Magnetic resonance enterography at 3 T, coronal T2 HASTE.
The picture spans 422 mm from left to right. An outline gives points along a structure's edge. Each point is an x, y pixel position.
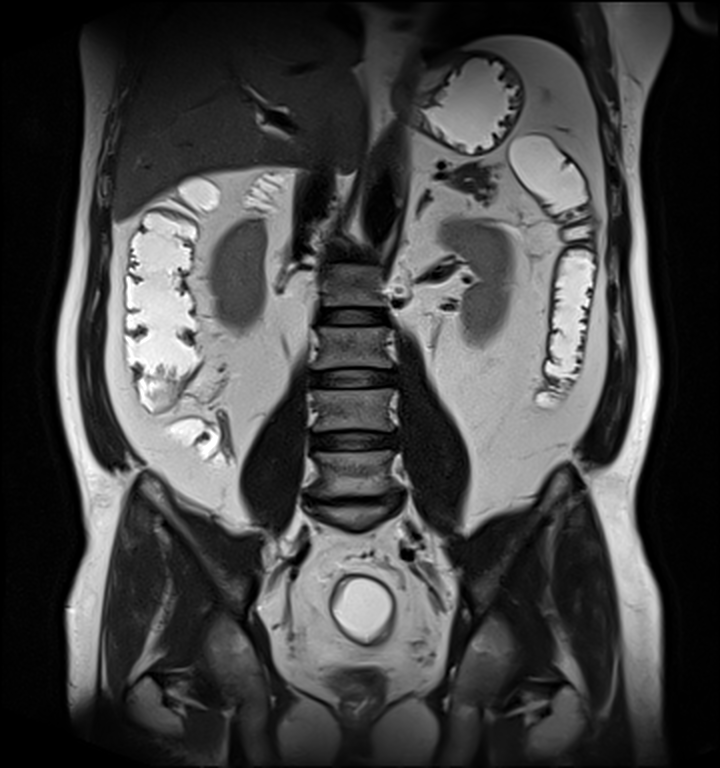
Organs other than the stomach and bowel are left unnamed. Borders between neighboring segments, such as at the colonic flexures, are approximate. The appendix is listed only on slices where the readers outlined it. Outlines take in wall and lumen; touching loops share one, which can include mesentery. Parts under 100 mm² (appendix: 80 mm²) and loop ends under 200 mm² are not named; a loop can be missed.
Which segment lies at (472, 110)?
Stomach.
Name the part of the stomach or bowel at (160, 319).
Ascending colon.
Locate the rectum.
Outline (344, 666) (381, 668) (385, 674) (387, 697) (381, 709) (361, 725) (346, 721) (340, 709) (340, 696) (334, 695) (324, 685) (324, 678) (330, 670).
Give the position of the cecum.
Outline (130, 372) (140, 376) (167, 376) (185, 387) (179, 390) (179, 397) (169, 411) (152, 415) (138, 403) (130, 383).
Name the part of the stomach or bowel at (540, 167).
Descending colon.
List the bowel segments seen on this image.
Seen on this image: the stomach on the left side, the duodenum on the right side, the jejunum/ileum on the right side, the appendix on the right side, the cecum on the right side, the ascending colon on the right side, the descending colon on the left side, the sigmoid colon and the rectum.